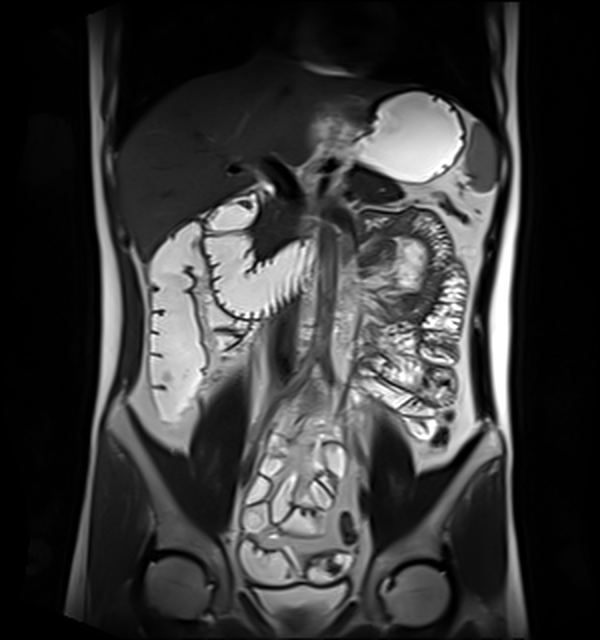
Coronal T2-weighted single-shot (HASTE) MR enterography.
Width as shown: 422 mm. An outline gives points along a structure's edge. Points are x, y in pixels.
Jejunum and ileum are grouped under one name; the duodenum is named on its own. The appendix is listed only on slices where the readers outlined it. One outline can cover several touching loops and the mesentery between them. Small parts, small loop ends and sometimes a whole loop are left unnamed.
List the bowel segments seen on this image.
The slice passes through the stomach on the left side, the duodenum on both sides, the small intestine (jejunum and ileum) on both sides, the ascending colon on the right side, the transverse colon on both sides, the descending colon on the left side and the sigmoid colon on the left side.
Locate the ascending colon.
Outline 144,268 170,274 191,272 195,276 193,295 199,306 199,323 205,328 203,343 211,350 211,363 205,368 207,371 193,398 193,407 184,409 175,421 158,419 146,387 150,314 148,286 142,279.
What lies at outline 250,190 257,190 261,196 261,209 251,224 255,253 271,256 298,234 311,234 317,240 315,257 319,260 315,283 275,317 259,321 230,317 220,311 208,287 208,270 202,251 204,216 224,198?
Duodenum.
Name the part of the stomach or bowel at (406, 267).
Transverse colon.